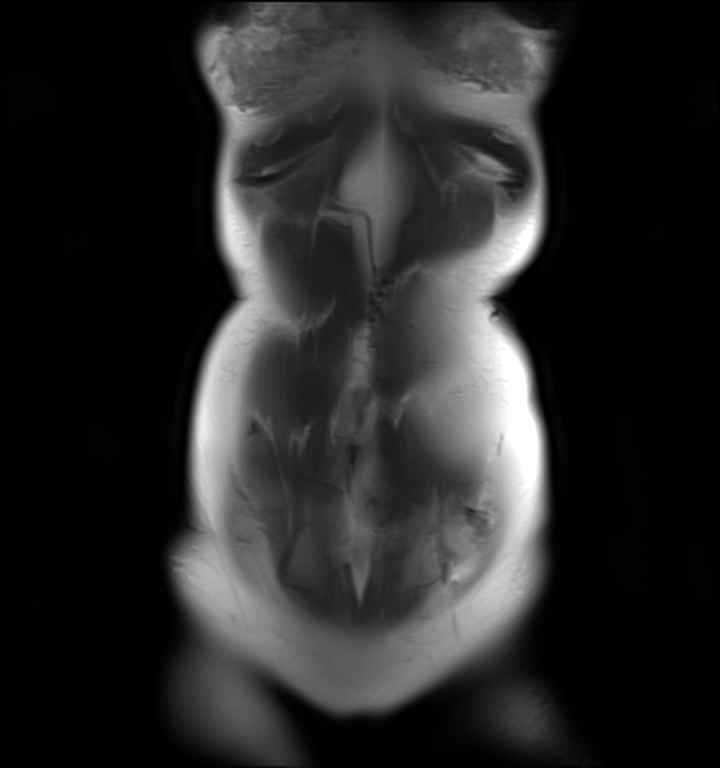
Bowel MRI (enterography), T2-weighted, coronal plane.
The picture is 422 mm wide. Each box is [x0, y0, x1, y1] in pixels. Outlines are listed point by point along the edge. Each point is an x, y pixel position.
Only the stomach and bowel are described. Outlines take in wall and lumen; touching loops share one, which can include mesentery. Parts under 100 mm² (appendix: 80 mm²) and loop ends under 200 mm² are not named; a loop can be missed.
None of the segments from stomach to rectum is seen here.